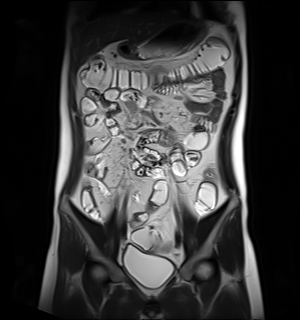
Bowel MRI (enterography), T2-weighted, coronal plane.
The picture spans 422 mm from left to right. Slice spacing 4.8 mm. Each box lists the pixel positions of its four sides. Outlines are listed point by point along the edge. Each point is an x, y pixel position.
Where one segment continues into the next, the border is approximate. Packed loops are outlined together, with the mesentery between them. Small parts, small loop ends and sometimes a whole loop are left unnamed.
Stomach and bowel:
- Stomach: outline (193, 18) (201, 21) (207, 27) (207, 34) (193, 48) (184, 53) (176, 56) (143, 60) (125, 58) (121, 56) (117, 50) (118, 45) (122, 42) (140, 42) (169, 24)
- Small bowel: outline (88, 88) (94, 89) (101, 94) (109, 89) (117, 89) (120, 91) (131, 89) (140, 92) (144, 96) (152, 96) (160, 100) (153, 104) (152, 112) (159, 122) (163, 124) (162, 125) (159, 125) (155, 121) (144, 115) (140, 109) (138, 109) (133, 114) (123, 101) (117, 101) (121, 111) (116, 114) (114, 118) (117, 121) (120, 133) (124, 137) (112, 137) (109, 143) (102, 151) (104, 162) (107, 167) (107, 171) (102, 180) (110, 193) (106, 197) (99, 190) (98, 182) (85, 171) (86, 164) (93, 160) (93, 156) (84, 153) (84, 144) (95, 136) (101, 137) (110, 134) (103, 123) (87, 126) (83, 122) (84, 115) (80, 115) (80, 100) (85, 95) (85, 91), not counting the area inside outline (98, 104) (100, 104) (100, 105) (103, 108) (106, 109) (105, 113) (103, 115) (99, 114) (97, 112) (95, 112) (94, 111) (98, 108) (98, 107) (99, 106); outline (84, 177) (87, 177) (90, 180) (92, 196) (94, 199) (96, 208) (100, 213) (100, 219) (95, 219) (91, 217) (85, 211) (81, 203) (81, 187) (82, 179); outline (220, 67) (225, 73) (224, 88) (226, 97) (222, 103) (222, 109) (216, 123) (216, 128) (213, 132) (209, 134) (209, 142) (207, 146) (200, 151) (201, 158) (199, 162) (187, 171) (182, 180) (176, 181) (172, 177) (170, 177) (167, 201) (152, 214) (150, 214) (148, 219) (143, 224) (135, 228) (131, 228) (129, 226) (129, 222) (132, 219) (133, 214) (146, 210) (145, 205) (150, 197) (155, 181) (154, 179) (148, 176) (136, 175) (131, 168) (130, 164) (133, 158) (131, 156) (130, 149) (133, 145) (134, 139) (139, 132) (146, 129) (157, 128) (173, 133) (175, 136) (175, 142) (180, 143) (184, 137) (192, 131) (195, 125) (195, 123) (192, 120) (193, 114) (185, 107) (183, 98) (180, 99) (171, 94) (158, 94) (153, 91) (152, 87) (155, 84) (163, 82) (182, 82) (189, 77) (200, 76), not counting the area inside outline (207, 81) (210, 81) (212, 84) (214, 97) (211, 100) (197, 101) (190, 98) (183, 92) (182, 93) (182, 91) (188, 85) (197, 85) and outline (149, 144) (157, 144) (160, 147) (161, 146) (163, 148) (171, 148) (168, 151) (167, 153) (166, 153) (165, 152) (160, 152) (158, 150) (157, 150) (154, 148) (149, 147) (147, 145); outline (139, 191) (140, 192) (140, 193) (138, 195) (138, 202) (137, 203) (136, 202) (136, 200) (135, 199) (135, 198) (132, 195) (133, 194) (135, 194) (136, 193) (137, 193)
- Transverse colon: outline (210, 36) (220, 38) (229, 47) (230, 55) (221, 66) (209, 72) (189, 76) (182, 81) (163, 81) (155, 83) (152, 86) (149, 85) (147, 88) (140, 91) (131, 88) (123, 90) (109, 88) (101, 93) (94, 88) (86, 87) (81, 82) (79, 76) (81, 70) (87, 67) (90, 60) (96, 55) (103, 57) (108, 69) (124, 68) (144, 72) (162, 72) (164, 70) (168, 72) (182, 64) (191, 62) (197, 56) (200, 46)
- Descending colon: box left=196, top=164, right=217, bottom=195
- Sigmoid colon: box left=130, top=211, right=172, bottom=253; box left=194, top=190, right=218, bottom=214